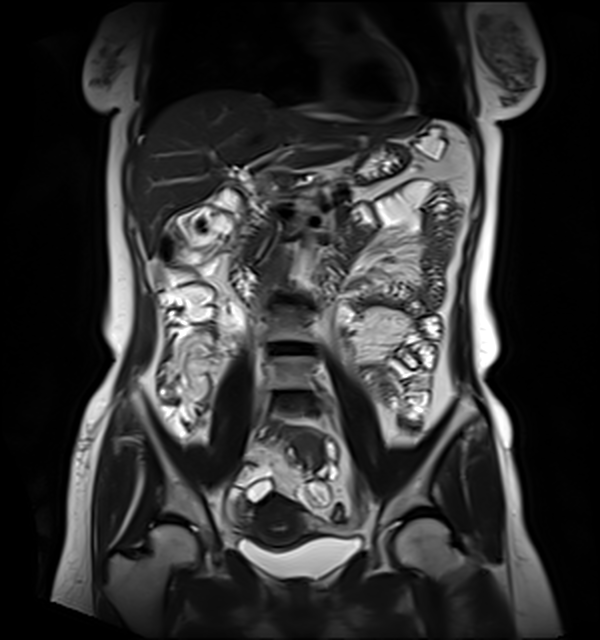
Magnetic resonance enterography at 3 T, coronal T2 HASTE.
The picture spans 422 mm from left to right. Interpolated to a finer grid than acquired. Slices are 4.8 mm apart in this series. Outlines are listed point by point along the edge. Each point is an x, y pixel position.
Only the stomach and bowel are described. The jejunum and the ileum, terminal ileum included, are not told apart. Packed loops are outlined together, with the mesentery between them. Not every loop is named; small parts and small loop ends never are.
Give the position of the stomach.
Outline 266,170 293,170 298,174 313,172 315,181 291,193 282,191 275,197 266,197 254,189 256,178; outline 374,136 387,136 390,144 401,142 409,148 411,159 407,167 393,177 358,185 350,166 368,149 368,140.
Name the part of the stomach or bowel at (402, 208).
Transverse colon.
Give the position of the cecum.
Outline 162,358 170,364 207,364 211,368 207,413 185,437 174,437 160,413 156,370.
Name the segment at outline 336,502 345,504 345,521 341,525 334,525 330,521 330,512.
Sigmoid colon.
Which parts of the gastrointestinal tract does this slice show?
This slice shows the stomach, the duodenum on both sides, the jejunum/ileum on both sides, the cecum on the right side, the ascending colon on the right side, the transverse colon on the left side and the sigmoid colon on the left side.